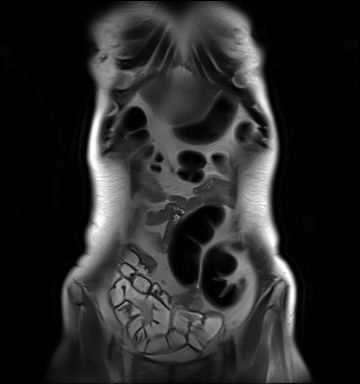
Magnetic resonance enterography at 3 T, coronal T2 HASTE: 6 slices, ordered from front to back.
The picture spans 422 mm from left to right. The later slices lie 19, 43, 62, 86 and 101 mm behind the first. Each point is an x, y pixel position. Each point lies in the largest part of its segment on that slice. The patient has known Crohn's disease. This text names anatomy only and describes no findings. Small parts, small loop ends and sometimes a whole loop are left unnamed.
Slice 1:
Stomach (216, 123), small bowel (120, 297), transverse colon (131, 129), sigmoid colon (198, 228).
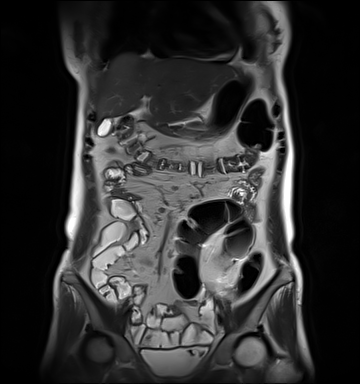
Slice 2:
Stomach (230, 97), small bowel (208, 305), transverse colon (255, 131), descending colon (257, 256), sigmoid colon (204, 219).
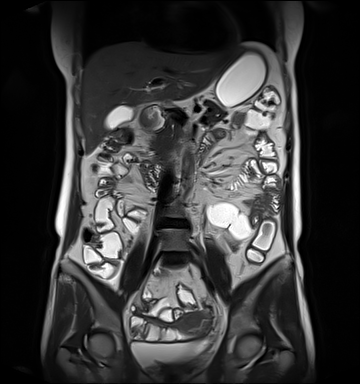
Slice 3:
Stomach (244, 77), duodenum (207, 141), small bowel (127, 222), cecum (112, 245), ascending colon (89, 236), transverse colon (259, 117), descending colon (264, 238), sigmoid colon (224, 215).
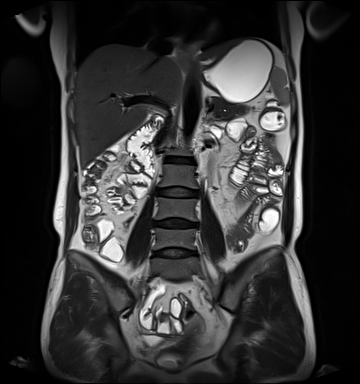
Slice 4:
Stomach (240, 75), duodenum (138, 145), small bowel (233, 126), ascending colon (97, 229), descending colon (272, 119), sigmoid colon (190, 314), rectum (171, 360).
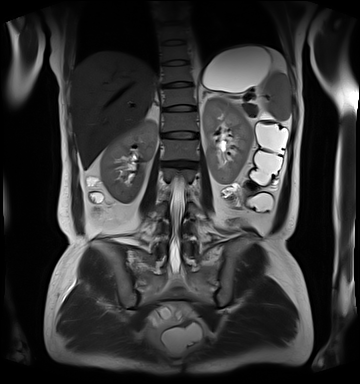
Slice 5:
Stomach (235, 70), small bowel (230, 193), ascending colon (95, 197), descending colon (272, 137), rectum (176, 340).
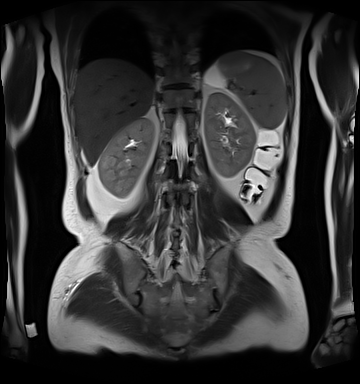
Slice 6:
Stomach (214, 77), descending colon (256, 178).
Summary: stomach (slices 1, 2, 3, 4, 5 and 6); duodenum (slices 3 and 4); small bowel (slices 1, 2, 3, 4 and 5); cecum (slice 3); ascending colon (slices 3, 4 and 5); transverse colon (slices 1, 2 and 3); descending colon (slices 2, 3, 4, 5 and 6); sigmoid colon (slices 1, 2, 3 and 4); rectum (slices 4 and 5).